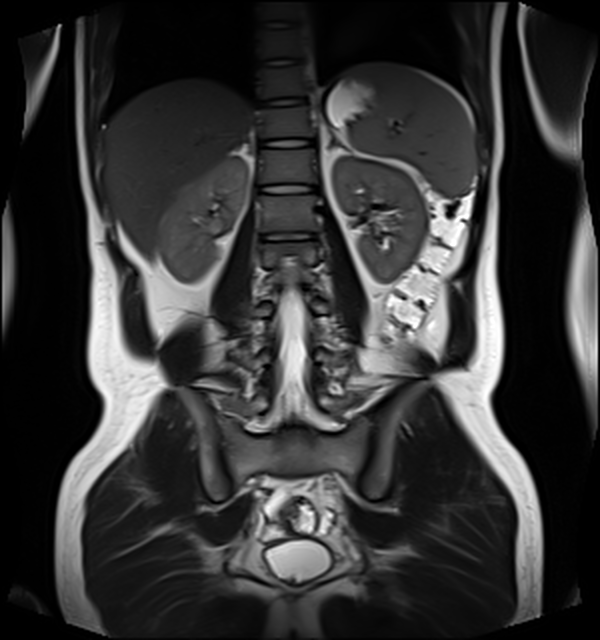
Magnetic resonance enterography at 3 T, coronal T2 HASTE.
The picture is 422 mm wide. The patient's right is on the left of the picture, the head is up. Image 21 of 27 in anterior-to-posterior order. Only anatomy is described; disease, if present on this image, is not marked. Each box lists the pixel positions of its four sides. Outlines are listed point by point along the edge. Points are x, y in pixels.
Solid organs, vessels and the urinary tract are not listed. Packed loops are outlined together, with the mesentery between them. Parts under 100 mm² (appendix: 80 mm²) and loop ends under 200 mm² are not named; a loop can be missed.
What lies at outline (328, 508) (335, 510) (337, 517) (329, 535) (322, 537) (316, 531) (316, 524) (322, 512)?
Jejunum/ileum.
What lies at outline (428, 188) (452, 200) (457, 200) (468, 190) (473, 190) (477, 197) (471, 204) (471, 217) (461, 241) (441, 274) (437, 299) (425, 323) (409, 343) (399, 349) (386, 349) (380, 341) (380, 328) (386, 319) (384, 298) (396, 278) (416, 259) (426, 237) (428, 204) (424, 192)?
Descending colon.
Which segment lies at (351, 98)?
Stomach.
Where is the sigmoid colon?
Outline (276, 490) (283, 492) (286, 498) (305, 496) (311, 500) (321, 514) (313, 535) (294, 533) (281, 523) (264, 519) (262, 504).
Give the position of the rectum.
Box left=260, top=522, right=335, bottom=587.
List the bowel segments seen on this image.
This slice shows the stomach to the left of the midline, the jejunum/ileum, the descending colon to the left of the midline, the sigmoid colon and the rectum.